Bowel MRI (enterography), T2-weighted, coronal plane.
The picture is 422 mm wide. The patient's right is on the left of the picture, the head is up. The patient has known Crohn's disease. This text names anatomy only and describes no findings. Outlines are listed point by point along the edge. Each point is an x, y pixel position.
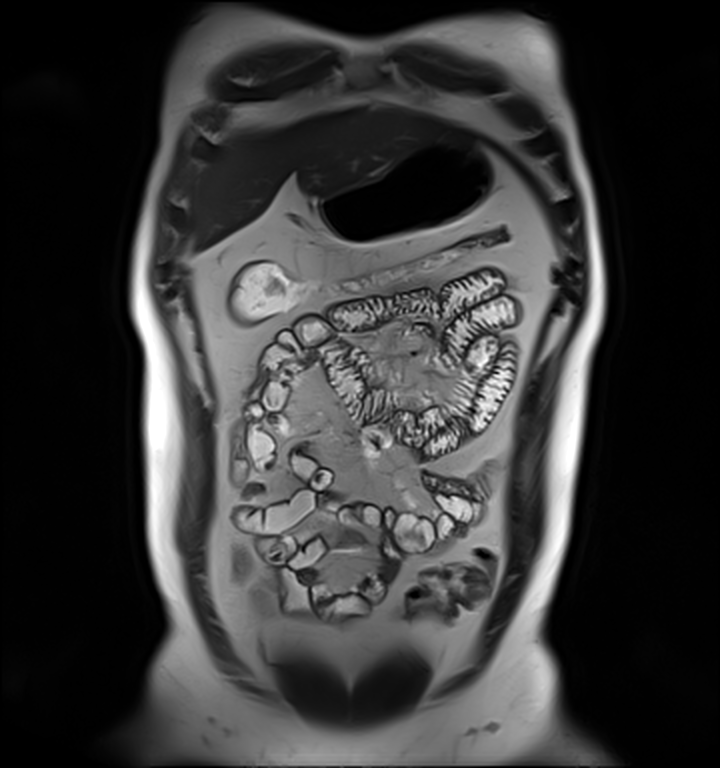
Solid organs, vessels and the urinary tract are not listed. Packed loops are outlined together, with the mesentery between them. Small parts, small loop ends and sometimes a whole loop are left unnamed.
Seen on this image: the stomach, the small bowel on both sides of the midline, the transverse colon on both sides of the midline, the descending colon to the left of the midline and the sigmoid colon to the left of the midline.
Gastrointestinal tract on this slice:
- Stomach: outline 446,140 475,144 491,160 493,183 489,197 479,207 441,225 410,229 365,243 346,243 324,225 318,202 326,194 373,176 412,146
- Small bowel: outline 482,266 499,268 507,280 503,293 517,298 523,306 521,325 495,330 498,346 508,340 515,342 517,369 485,435 474,437 431,463 416,459 413,445 394,441 391,449 379,452 377,465 370,469 360,453 358,430 362,422 350,417 346,404 336,397 318,359 305,371 293,374 291,395 283,408 289,429 283,435 273,434 277,446 277,455 271,460 273,471 260,473 253,463 247,468 245,483 255,480 263,484 265,491 240,501 240,488 230,481 230,432 234,422 244,417 244,406 252,401 244,397 242,390 260,379 258,354 272,343 278,330 289,330 296,316 323,312 338,300 370,294 391,296 420,286 431,288 439,296 442,284, minus the area inside outline 414,314 451,320 441,332 439,349 430,349 423,358 424,366 440,372 457,368 459,372 453,382 455,387 441,407 438,406 442,398 435,391 418,389 408,395 400,389 402,366 406,361 403,353 382,355 370,365 363,347 350,345 340,337 340,332 371,330 and outline 260,418 263,418 265,420 265,423 269,426 269,429 273,433 270,433 267,429 264,429 264,426 262,425 262,422 260,421; outline 302,442 309,444 304,456 315,458 320,468 333,470 333,483 326,492 345,496 350,506 354,502 371,502 382,508 391,506 398,514 425,516 430,522 436,521 430,510 440,506 432,499 434,490 420,483 420,470 425,468 430,474 467,482 472,470 491,462 493,471 487,480 491,493 481,500 487,506 487,515 481,525 466,527 467,533 461,539 436,537 429,549 412,551 401,564 397,579 387,586 383,601 370,603 371,611 365,617 328,623 284,615 278,609 278,576 256,553 252,540 258,536 236,527 234,512 242,504 267,508 276,500 289,500 300,488 310,487 303,479 294,477 290,469 290,452, minus the area inside outline 316,504 318,508 335,514 346,526 363,520 374,530 381,528 379,545 374,545 369,537 358,541 355,529 340,531 329,543 319,531 312,533 303,545 298,543 295,535 286,532 299,526 and outline 358,552 383,558 373,575 368,573 349,591 335,595 327,583 318,581 320,572 314,564 320,558 351,558; outline 414,320 429,320 433,322 439,330 437,337 428,339 420,335 409,341 402,339 400,335 402,326
- Transverse colon: outline 502,224 509,226 513,241 485,253 470,253 463,259 440,265 435,271 394,279 369,289 322,289 313,297 302,299 295,309 274,315 257,327 242,327 228,317 226,290 234,272 246,262 271,258 288,278 335,284 344,276 365,274 386,264 427,254 434,248 447,246 452,240
- Descending colon: outline 472,546 487,546 499,556 495,575 472,557
- Sigmoid colon: outline 448,562 461,562 464,566 477,566 491,572 497,580 493,580 491,597 480,601 477,609 466,609 460,603 461,619 451,625 431,615 418,617 411,623 404,621 402,594 418,585 418,572 426,568 441,568